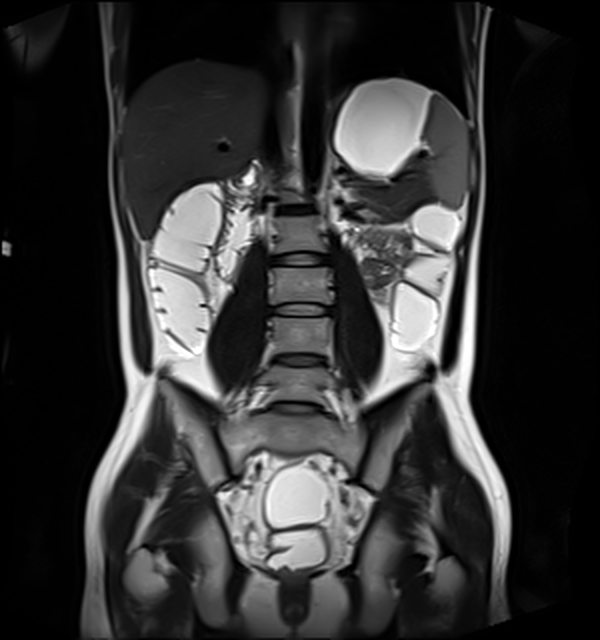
Magnetic resonance enterography at 3 T, coronal T2 HASTE.
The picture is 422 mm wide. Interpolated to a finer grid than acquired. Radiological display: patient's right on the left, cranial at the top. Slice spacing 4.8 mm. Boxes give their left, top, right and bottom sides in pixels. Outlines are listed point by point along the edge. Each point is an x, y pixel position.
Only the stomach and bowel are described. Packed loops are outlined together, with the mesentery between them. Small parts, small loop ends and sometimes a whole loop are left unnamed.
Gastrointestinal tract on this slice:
- Stomach: box left=330, top=76, right=435, bottom=183
- Duodenum: box left=214, top=160, right=259, bottom=283
- Small bowel: outline (368, 224) (405, 230) (411, 236) (411, 253) (401, 264) (399, 277) (393, 282) (385, 305) (372, 299) (360, 271) (362, 254) (352, 249) (344, 239) (346, 230)
- Ascending colon: box left=146, top=180, right=223, bottom=357
- Descending colon: outline (426, 204) (441, 204) (457, 212) (461, 229) (437, 296) (441, 313) (435, 335) (413, 359) (406, 361) (390, 345) (388, 302) (392, 286) (400, 277) (402, 264) (412, 253) (410, 216)
- Sigmoid colon: box left=262, top=462, right=331, bottom=519
- Rectum: box left=260, top=500, right=331, bottom=573